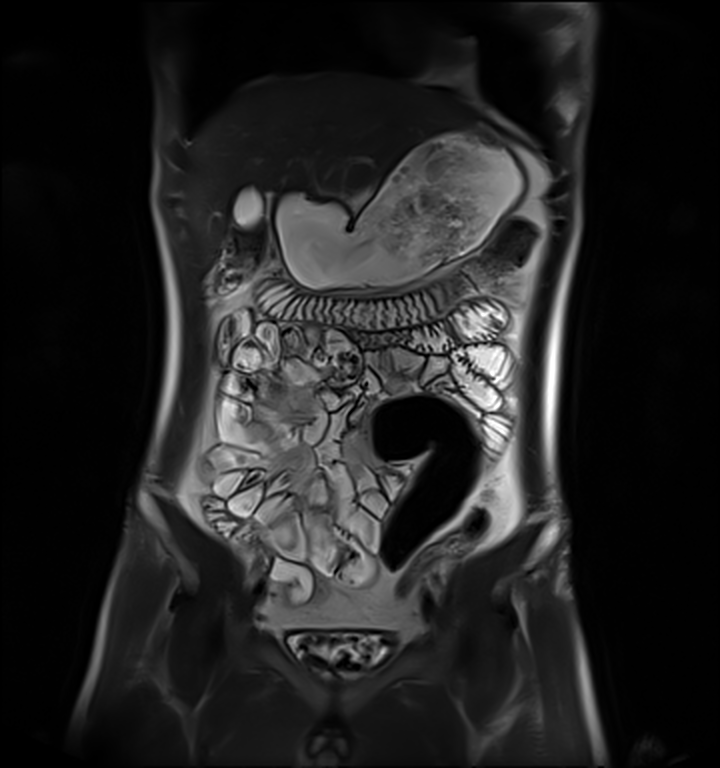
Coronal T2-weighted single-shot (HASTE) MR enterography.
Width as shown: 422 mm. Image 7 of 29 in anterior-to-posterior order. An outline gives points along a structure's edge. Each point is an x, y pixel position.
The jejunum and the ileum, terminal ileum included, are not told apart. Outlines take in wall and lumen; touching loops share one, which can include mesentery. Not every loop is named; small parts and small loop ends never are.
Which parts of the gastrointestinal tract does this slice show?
The slice passes through the stomach on both sides of the midline, the small intestine on both sides of the midline, the transverse colon on both sides of the midline, the descending colon to the left of the midline and the sigmoid colon.
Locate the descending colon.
Outline 476,506 481,506 489,512 491,525 487,535 473,551 464,553 432,549 440,538 452,530 457,530 466,514.
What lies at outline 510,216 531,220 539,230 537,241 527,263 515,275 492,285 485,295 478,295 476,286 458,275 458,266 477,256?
Transverse colon.
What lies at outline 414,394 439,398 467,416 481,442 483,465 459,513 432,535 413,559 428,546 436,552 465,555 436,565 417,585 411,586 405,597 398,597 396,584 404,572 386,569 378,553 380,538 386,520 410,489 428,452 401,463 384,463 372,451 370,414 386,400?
Sigmoid colon.
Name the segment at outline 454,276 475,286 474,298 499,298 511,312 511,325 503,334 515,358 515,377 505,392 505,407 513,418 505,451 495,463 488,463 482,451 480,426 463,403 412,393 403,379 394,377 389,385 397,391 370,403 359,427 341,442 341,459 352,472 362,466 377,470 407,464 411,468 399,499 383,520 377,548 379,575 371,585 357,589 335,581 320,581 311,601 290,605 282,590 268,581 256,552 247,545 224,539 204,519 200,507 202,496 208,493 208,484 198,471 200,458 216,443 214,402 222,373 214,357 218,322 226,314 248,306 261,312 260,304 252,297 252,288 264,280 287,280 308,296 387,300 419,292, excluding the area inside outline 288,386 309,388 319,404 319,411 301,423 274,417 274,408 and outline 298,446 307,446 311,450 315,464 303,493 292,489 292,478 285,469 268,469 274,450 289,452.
Small intestine.
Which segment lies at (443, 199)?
Stomach.